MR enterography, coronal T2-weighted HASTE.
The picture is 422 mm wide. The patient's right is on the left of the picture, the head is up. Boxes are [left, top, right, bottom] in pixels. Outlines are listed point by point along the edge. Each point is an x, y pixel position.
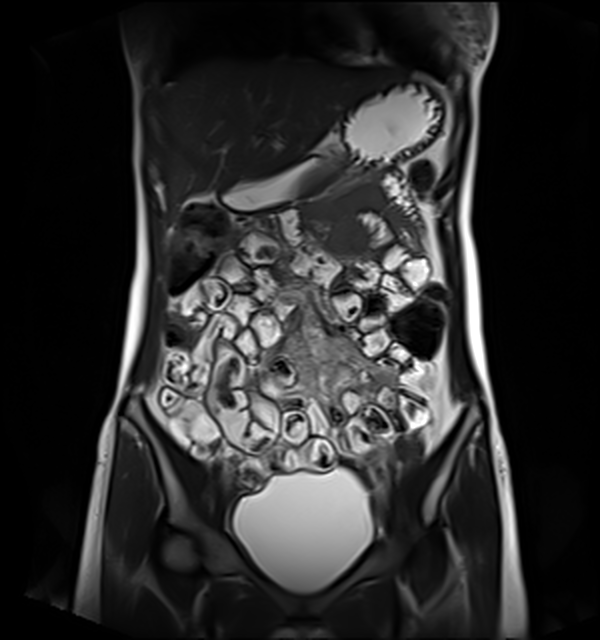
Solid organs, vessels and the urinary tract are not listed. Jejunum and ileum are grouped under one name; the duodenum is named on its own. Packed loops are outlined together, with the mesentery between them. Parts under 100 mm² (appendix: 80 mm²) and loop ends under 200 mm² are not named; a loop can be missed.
This slice shows the stomach on both sides of the midline, the small intestine (jejunum and ileum) on both sides of the midline, the cecum to the right of the midline, the ascending colon to the right of the midline, the transverse colon to the left of the midline, the descending colon to the left of the midline and the sigmoid colon to the left of the midline.
The stomach lies in 2 separate regions: outline 308,154 327,154 329,159 312,167 303,176 297,199 289,205 253,215 238,215 220,205 216,197 218,190 234,180 287,170; box [340, 78, 445, 167].
The small intestine (jejunum and ileum) occupies outline 390,168 399,168 407,176 407,189 425,222 421,245 429,258 431,273 419,293 391,316 387,329 408,354 420,362 431,362 433,366 423,386 431,406 431,419 413,435 396,435 391,443 380,443 363,455 350,453 329,473 292,471 287,475 274,475 259,495 238,493 232,487 232,480 238,473 236,462 194,459 172,437 168,418 158,405 158,390 164,385 160,381 162,364 170,348 191,352 202,341 202,326 197,321 186,321 181,313 172,311 174,304 202,278 216,275 222,258 234,249 240,220 275,212 296,202 337,200 366,184 377,184 382,172, not counting the area inside outline 304,218 333,220 333,229 323,247 314,245 308,239, outline 282,242 291,248 291,253 285,259 282,257, outline 364,250 365,253 359,257 334,257 338,254 353,254 354,252 363,252 and outline 282,270 286,276 309,280 321,290 323,299 343,328 343,335 380,372 393,374 395,385 382,383 367,367 338,363 319,374 319,393 312,395 300,381 298,368 287,353 271,359 266,357 268,350 286,339 286,322 296,311 295,303 274,303 284,281.
The cecum is seen at outline 170,312 175,312 186,322 197,322 201,326 201,335 191,351 174,349 164,343 164,324.
The ascending colon lies at outline 190,202 215,202 229,220 229,237 219,257 211,262 199,281 172,297 166,289 170,238 180,212.
The transverse colon is seen at outline 430,282 439,282 447,290 447,313 443,318 439,349 429,361 424,361 408,353 396,341 390,331 390,320.
The descending colon occupies box [408, 156, 437, 201].
The sigmoid colon lies in 2 separate regions: outline 348,456 353,456 360,464 363,464 369,470 369,477 373,482 373,487 371,489 368,489 364,485 360,474 353,467 342,465 340,463; outline 432,412 433,421 419,432 423,444 419,457 411,461 396,459 394,455 396,436 417,434 432,419.